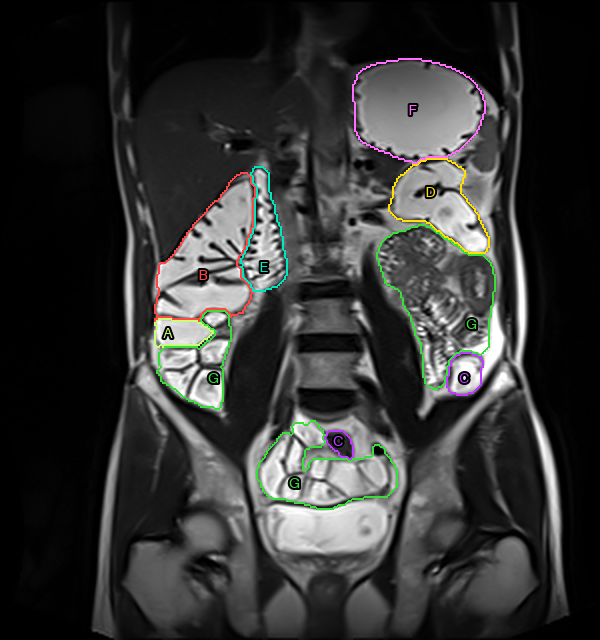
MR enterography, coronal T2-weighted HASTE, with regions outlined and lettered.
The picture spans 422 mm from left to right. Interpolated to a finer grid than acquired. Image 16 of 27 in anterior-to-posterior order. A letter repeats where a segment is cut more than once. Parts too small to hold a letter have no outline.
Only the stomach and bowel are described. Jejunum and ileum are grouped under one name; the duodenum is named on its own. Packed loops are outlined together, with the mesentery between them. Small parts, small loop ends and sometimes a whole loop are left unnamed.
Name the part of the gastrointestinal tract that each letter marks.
A: cecum
B: ascending colon
C: sigmoid colon
D: descending colon
E: duodenum
F: stomach
G: small bowel